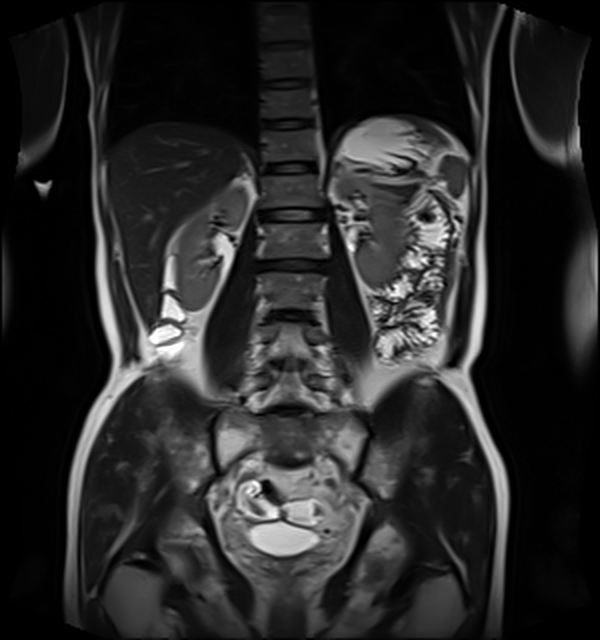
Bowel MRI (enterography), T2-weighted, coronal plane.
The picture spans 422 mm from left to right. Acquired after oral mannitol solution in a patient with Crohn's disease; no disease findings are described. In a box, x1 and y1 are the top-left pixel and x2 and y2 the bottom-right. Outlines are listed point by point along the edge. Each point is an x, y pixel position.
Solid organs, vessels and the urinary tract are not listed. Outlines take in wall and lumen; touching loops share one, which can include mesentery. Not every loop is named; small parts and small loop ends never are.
This slice shows the stomach on the left side, the small intestine on both sides, the ascending colon on the right side, the descending colon on the left side and the sigmoid colon.
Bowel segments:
- Stomach: box x1=336 y1=116 x2=437 y2=173
- Small intestine: outline 242,478 261,480 263,497 276,506 283,506 286,500 298,498 317,500 319,517 307,529 287,523 258,523 248,519 234,505 234,488; outline 424,188 433,192 447,220 447,245 441,268 443,289 437,306 439,323 443,325 431,347 409,361 390,365 374,351 378,326 368,307 368,292 385,286 398,273 410,231 404,210, not counting the area inside outline 426,206 429,208 431,223 422,223 416,217
- Ascending colon: outline 170,254 175,258 177,299 187,312 187,321 183,336 185,345 181,353 173,359 166,359 156,353 146,334 158,317 162,272 164,262
- Descending colon: outline 432,190 439,192 444,198 453,202 461,216 461,223 457,230 457,245 455,246 453,285 445,300 443,323 440,323 438,306 444,289 442,268 446,261 446,246 448,245 448,232 446,231 448,218 444,215 442,204
- Sigmoid colon: outline 266,480 269,480 281,492 285,498 283,505 276,505 266,497 262,489 262,484